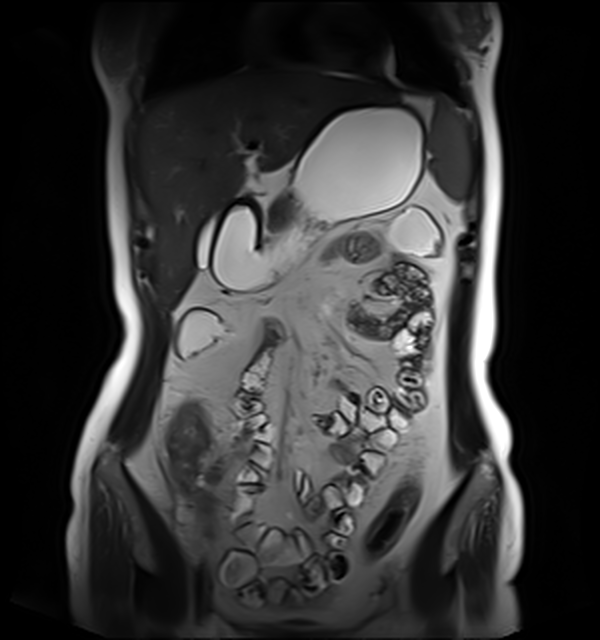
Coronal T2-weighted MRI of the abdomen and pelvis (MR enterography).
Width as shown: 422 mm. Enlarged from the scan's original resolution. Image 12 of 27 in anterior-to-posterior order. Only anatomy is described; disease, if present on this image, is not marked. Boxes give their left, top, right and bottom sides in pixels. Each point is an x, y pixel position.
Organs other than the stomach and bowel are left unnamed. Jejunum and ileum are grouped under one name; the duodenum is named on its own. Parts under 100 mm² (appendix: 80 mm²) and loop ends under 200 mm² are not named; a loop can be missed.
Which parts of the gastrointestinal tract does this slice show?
The slice passes through the stomach on both sides of the midline, the small bowel on both sides of the midline, the cecum to the right of the midline, the ascending colon to the right of the midline, the transverse colon on both sides of the midline and the sigmoid colon to the left of the midline.
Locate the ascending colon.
Box left=164, top=400, right=213, bottom=443.
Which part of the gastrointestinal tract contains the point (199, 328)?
Transverse colon.
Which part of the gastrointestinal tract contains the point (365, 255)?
Small bowel.
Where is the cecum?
Box left=166, top=440, right=207, bottom=491.